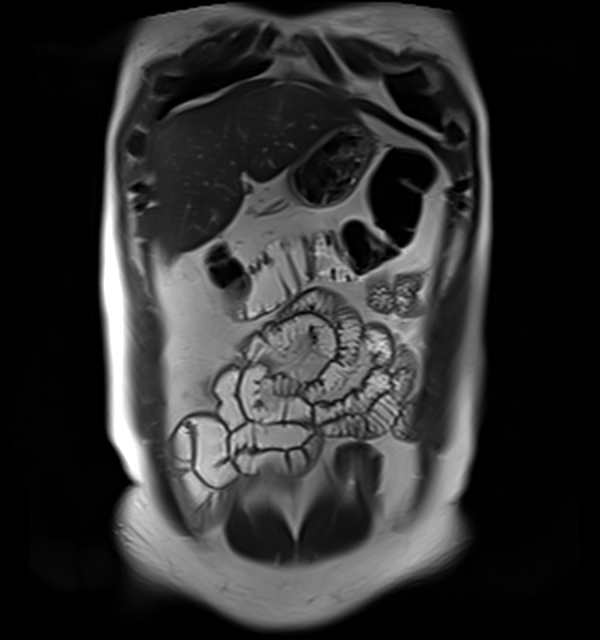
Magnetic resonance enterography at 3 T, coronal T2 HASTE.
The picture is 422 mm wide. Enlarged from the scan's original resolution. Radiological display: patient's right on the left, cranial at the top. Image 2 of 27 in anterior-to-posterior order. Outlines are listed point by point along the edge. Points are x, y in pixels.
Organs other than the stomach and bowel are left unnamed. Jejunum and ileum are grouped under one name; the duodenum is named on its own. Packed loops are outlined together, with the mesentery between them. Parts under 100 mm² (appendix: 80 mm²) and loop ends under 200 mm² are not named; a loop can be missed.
The stomach lies at outline 350,122 363,122 377,138 377,151 359,183 349,197 325,209 308,209 305,203 296,203 286,189 288,172 322,138.
The small intestine lies in 2 separate regions: outline 314,286 337,292 359,312 364,322 385,324 397,341 413,352 415,381 409,399 413,406 415,437 411,441 396,439 391,433 373,439 326,437 317,461 305,475 240,475 220,489 209,503 196,507 186,493 182,472 174,463 170,434 186,414 214,411 214,376 220,368 238,361 238,344 248,334 259,330 264,322 273,320 302,290, not counting the area inside outline 300,336 307,336 311,340 311,347 327,360 319,373 307,381 302,381 287,371 274,371 270,365 272,354 287,352 294,340 and outline 362,350 367,352 371,362 367,373 361,378 357,387 352,387 343,395 334,397 334,394 344,385 346,376 353,372 358,365; outline 402,272 417,272 423,278 419,290 421,311 413,317 398,317 393,313 384,315 370,309 366,305 368,280 381,276 391,282 396,274.
Transverse colon: outline 390,146 425,150 439,168 435,185 423,196 423,213 415,239 395,259 353,281 336,283 316,277 275,311 253,321 232,319 224,292 214,287 206,275 204,254 208,246 225,240 231,253 247,266 272,240 297,244 302,236 309,238 320,230 337,232 348,218 359,218 371,224 366,205 366,184 370,172.
The sigmoid colon lies at outline 344,444 365,444 379,452 379,507 368,507 362,495 362,478 368,471 365,463 352,459 347,481 340,481 334,473 336,452.